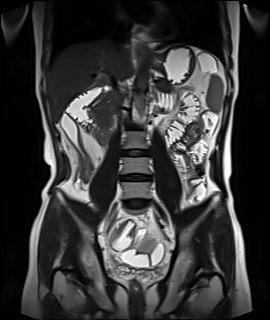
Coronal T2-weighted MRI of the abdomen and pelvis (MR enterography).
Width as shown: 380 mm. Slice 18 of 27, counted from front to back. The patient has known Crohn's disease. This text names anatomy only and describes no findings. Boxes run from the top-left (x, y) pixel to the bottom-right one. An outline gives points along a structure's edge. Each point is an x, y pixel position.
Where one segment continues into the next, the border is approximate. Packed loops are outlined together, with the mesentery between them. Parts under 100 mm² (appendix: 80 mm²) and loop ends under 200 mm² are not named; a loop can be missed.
This slice shows the stomach on the left side, the duodenum on the right side, the jejunum/ileum on both sides, the cecum on the right side, the ascending colon on the right side, the transverse colon on the left side, the descending colon on the left side and the sigmoid colon on both sides.
The stomach is seen at box (154, 45) to (195, 84).
The duodenum lies at outline 95,86 102,87 103,91 91,105 90,113 98,125 108,132 105,146 101,146 91,134 86,132 65,111 68,105 79,94.
The jejunum/ileum lies in 4 separate regions: outline 77,167 80,168 78,170 78,175 85,189 84,192 80,192 73,189 73,182; outline 118,220 124,221 121,225 120,225 117,228 116,228 115,227 115,224; outline 157,91 161,91 169,95 172,94 176,98 174,106 170,111 166,112 163,106 156,105 152,109 150,114 147,114 149,103 153,98 153,94; box (164, 91) to (208, 179).
The cecum lies at box (79, 166) to (93, 182).
The ascending colon occupies outline 65,112 78,125 83,146 92,162 93,167 90,167 88,165 81,166 79,164 77,150 67,138 60,126 61,117.
The transverse colon lies at outline 200,52 206,52 210,54 211,56 199,63 197,60 197,55.
The descending colon appears in 3 parts: box (187, 175) to (207, 204); box (199, 56) to (218, 74); box (199, 110) to (218, 137).
The sigmoid colon is seen at outline 127,219 132,219 135,223 136,228 140,226 147,230 146,240 154,238 157,243 161,242 164,244 164,257 158,264 148,268 133,268 124,263 120,259 120,253 115,251 110,246 112,232 117,230, not counting the area inside outline 133,245 134,246 137,246 137,248 136,248 134,246 133,246.